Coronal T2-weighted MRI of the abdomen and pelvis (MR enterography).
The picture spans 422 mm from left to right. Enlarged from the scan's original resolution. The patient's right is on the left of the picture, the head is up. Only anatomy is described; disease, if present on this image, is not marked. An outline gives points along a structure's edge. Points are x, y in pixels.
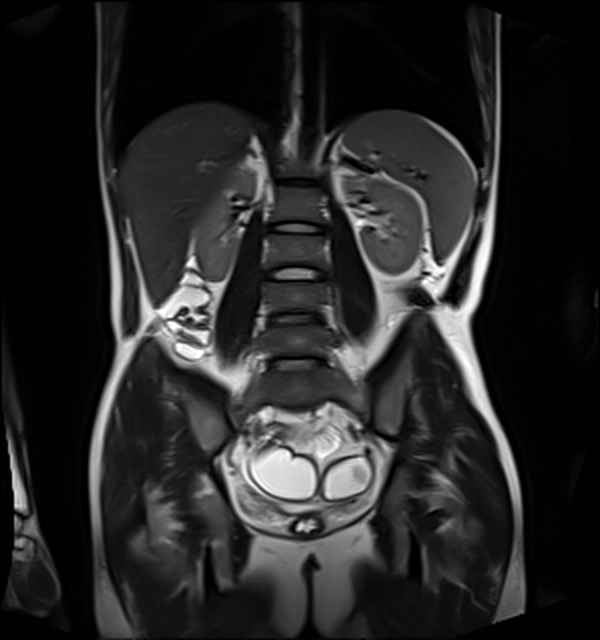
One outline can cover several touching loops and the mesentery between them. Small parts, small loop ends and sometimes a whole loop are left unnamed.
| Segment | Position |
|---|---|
| small intestine | outline 324,426 337,426 343,432 341,447 331,457 320,457 314,451 314,440 |
| ascending colon | outline 190,254 195,256 199,271 211,290 211,301 207,306 209,341 203,355 195,361 186,361 174,353 174,342 184,338 179,333 168,331 156,311 156,306 174,291 |
| descending colon | outline 424,228 431,232 433,255 443,264 445,273 441,279 422,287 416,285 414,280 420,273 420,246 |
| sigmoid colon | outline 268,444 285,444 292,454 307,452 317,462 320,478 324,468 336,458 350,454 367,456 375,466 373,483 365,493 343,501 326,501 319,493 313,498 317,501 309,503 276,499 252,481 252,468 246,461 246,454 253,454 260,446 |
| rectum | outline 306,512 313,512 323,518 323,531 311,537 290,533 288,526 |